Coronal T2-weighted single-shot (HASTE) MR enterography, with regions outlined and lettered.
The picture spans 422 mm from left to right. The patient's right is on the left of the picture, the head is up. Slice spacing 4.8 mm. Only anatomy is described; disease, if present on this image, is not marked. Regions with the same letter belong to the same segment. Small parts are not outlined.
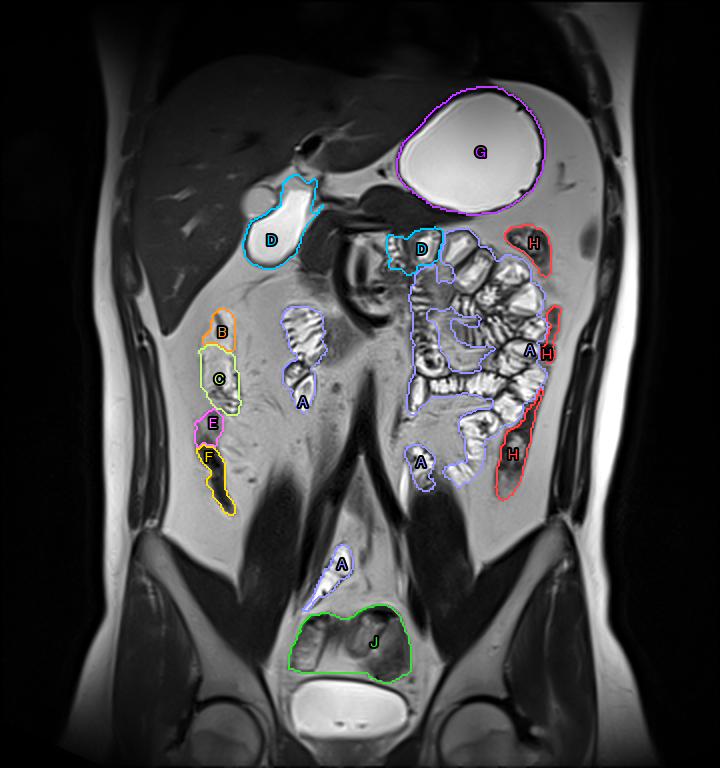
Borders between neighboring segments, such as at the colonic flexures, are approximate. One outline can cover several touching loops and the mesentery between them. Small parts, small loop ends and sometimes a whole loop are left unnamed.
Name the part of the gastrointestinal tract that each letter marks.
A: small intestine
B: transverse colon
C: ascending colon
D: duodenum
E: cecum
F: appendix
G: stomach
H: descending colon
J: sigmoid colon